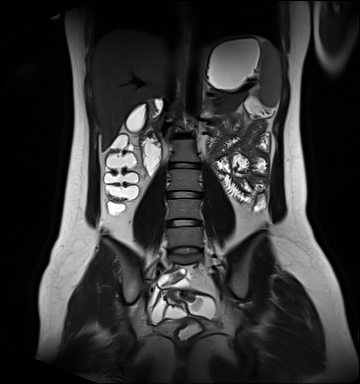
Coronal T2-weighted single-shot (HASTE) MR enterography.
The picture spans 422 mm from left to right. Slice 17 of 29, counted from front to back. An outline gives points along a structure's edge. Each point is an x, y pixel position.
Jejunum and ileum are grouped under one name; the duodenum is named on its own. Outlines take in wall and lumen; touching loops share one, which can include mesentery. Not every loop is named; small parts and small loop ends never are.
The stomach lies in 2 separate regions: outline 142,102 144,102 149,107 148,118 142,130 132,133 125,128 125,118 133,107; outline 240,37 254,37 260,44 261,54 256,73 237,90 215,89 206,81 205,70 208,56 217,44.
Duodenum, 2 separate parts: outline 149,125 153,128 162,144 162,159 158,169 151,177 146,174 142,166 138,145 140,135; outline 155,97 162,98 164,106 161,114 156,119 151,120 149,118 150,107 145,102.
Small intestine (jejunum and ileum), 2 separate parts: outline 178,267 183,267 190,273 189,284 185,287 171,288 168,295 172,303 182,303 184,305 187,315 179,320 165,319 158,324 152,324 147,307 151,287 162,274 170,272; outline 234,114 241,114 246,122 265,120 267,123 266,129 270,133 267,186 265,190 257,192 250,203 240,203 226,193 217,176 213,159 206,147 206,141 211,130 218,125 221,119.
The ascending colon occupies outline 120,133 127,134 129,143 133,146 132,151 137,160 134,170 139,175 138,186 140,191 135,199 125,203 126,207 122,212 113,216 106,209 107,197 103,182 104,159 109,146.
The descending colon appears in 2 parts: outline 250,95 255,96 265,107 273,109 273,114 268,118 250,118 243,107 244,100; outline 263,191 266,193 267,197 266,206 260,212 253,212 252,206 254,204 255,198 257,194.
The sigmoid colon occupies outline 173,288 190,288 212,296 217,306 216,317 212,320 207,320 190,315 182,302 176,302 170,297 169,291.
The rectum is seen at outline 188,318 193,318 200,322 204,327 204,330 186,341 180,341 175,337 174,332.